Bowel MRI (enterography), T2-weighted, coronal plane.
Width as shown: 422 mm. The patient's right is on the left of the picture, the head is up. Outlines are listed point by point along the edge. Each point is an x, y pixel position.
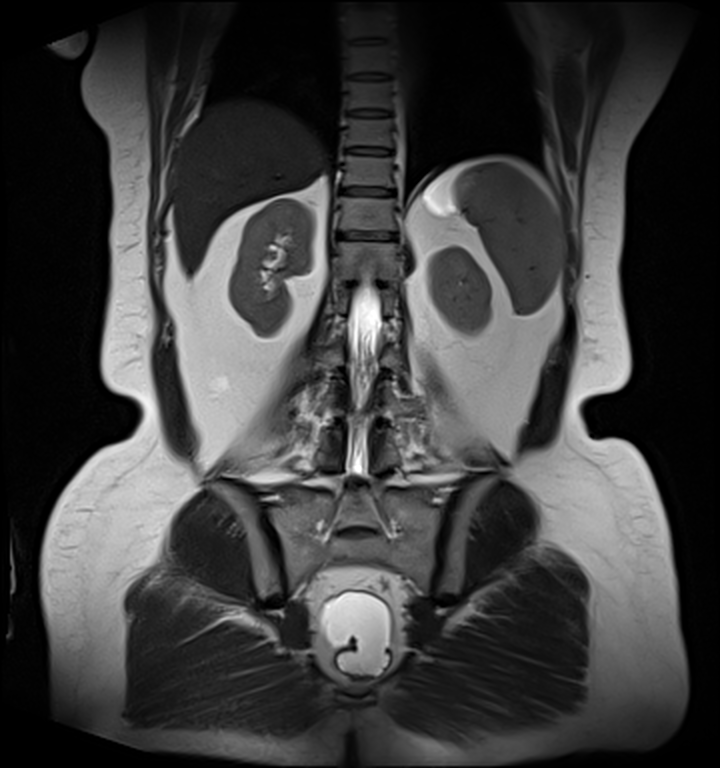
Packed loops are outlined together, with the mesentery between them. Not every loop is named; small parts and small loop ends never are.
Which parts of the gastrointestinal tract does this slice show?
This slice shows the stomach on the left side, the sigmoid colon and the rectum.
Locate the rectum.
Outline 382,600 393,618 393,635 387,648 391,665 373,679 348,679 334,667 334,656 356,637.
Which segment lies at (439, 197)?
Stomach.
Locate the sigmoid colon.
Outline 346,588 369,590 381,601 353,639 343,649 336,649 326,641 316,614 328,596.